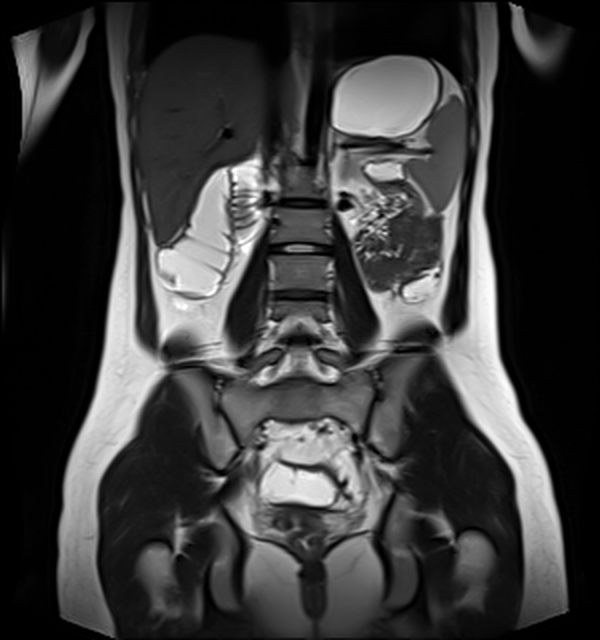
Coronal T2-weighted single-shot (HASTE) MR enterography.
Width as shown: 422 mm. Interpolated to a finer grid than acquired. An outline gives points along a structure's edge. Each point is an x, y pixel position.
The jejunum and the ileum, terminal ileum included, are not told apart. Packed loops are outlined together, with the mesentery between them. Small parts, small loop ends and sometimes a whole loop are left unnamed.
This slice shows the stomach, the duodenum to the right of the midline, the small intestine (jejunum and ileum) to the left of the midline, the ascending colon to the right of the midline, the descending colon to the left of the midline, the sigmoid colon on both sides of the midline and the rectum.
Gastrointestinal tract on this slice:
- Stomach: outline 392,52 427,56 439,68 443,80 441,99 427,121 417,131 397,139 370,139 336,131 328,119 334,80 356,62
- Duodenum: outline 256,154 263,158 265,164 257,202 263,221 251,247 247,251 240,251 234,241 234,228 230,219 232,184 228,168
- Small intestine (jejunum and ileum): outline 370,184 382,192 401,190 413,202 420,216 431,216 439,224 439,247 435,257 404,279 395,288 395,293 376,293 368,287 354,247 354,236 358,231 354,219 358,202 364,188
- Ascending colon: outline 216,168 225,168 229,172 233,259 215,295 190,301 185,309 180,309 174,305 174,294 160,285 154,258 158,248 167,246 182,231 200,188
- Descending colon: outline 368,158 391,158 403,162 403,173 423,196 423,215 418,213 414,202 403,189 382,191 373,181 368,183 364,179 360,166; outline 438,248 443,269 437,291 421,303 406,303 398,295 400,284 411,278 422,266 429,264 436,257
- Sigmoid colon: outline 340,450 349,450 353,456 361,484 361,499 346,497 342,491 331,507 310,509 274,507 258,495 256,482 260,470 270,460 287,458 302,464 321,462 329,466 330,460
- Rectum: outline 300,532 319,534 321,547 315,553 300,551 292,543 292,536